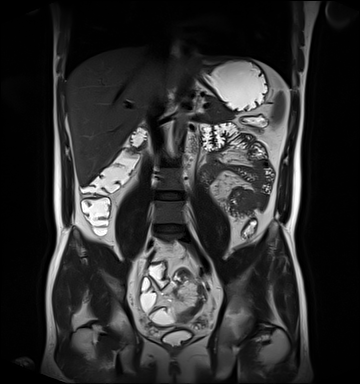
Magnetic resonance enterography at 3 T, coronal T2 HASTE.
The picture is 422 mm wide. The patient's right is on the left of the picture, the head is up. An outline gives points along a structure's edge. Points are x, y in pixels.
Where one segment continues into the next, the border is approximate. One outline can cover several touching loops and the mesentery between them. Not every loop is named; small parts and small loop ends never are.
This slice shows the stomach on the patient's left, the duodenum on the patient's right, the small intestine on both sides of the midline, the ascending colon on the patient's right, the transverse colon on the patient's right, the descending colon on the patient's left, the sigmoid colon and the rectum.
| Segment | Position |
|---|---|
| stomach | outline (228, 59) (248, 59) (256, 62) (262, 68) (268, 80) (269, 90) (264, 102) (258, 107) (249, 111) (235, 112) (229, 109) (201, 82) (200, 74) (204, 70) |
| duodenum | outline (140, 124) (144, 124) (148, 130) (148, 138) (143, 149) (135, 149) (129, 145) (128, 138) (134, 128) |
| small intestine | outline (181, 266) (187, 267) (192, 276) (201, 282) (206, 292) (205, 301) (201, 310) (196, 312) (188, 320) (178, 320) (167, 327) (158, 326) (149, 319) (140, 306) (139, 291) (141, 279) (144, 276) (149, 277) (151, 284) (157, 294) (156, 307) (170, 307) (173, 309) (176, 315) (179, 315) (187, 309) (193, 307) (198, 299) (198, 287) (195, 283) (186, 281) (177, 284) (173, 281) (173, 273); outline (225, 121) (234, 122) (243, 133) (250, 133) (257, 140) (262, 142) (267, 150) (269, 161) (275, 171) (275, 178) (265, 209) (262, 212) (256, 211) (252, 215) (241, 219) (234, 219) (229, 215) (221, 204) (221, 201) (228, 197) (234, 187) (242, 186) (250, 189) (251, 185) (248, 182) (229, 171) (222, 172) (208, 186) (206, 186) (199, 178) (200, 168) (206, 158) (206, 152) (200, 143) (199, 126) (202, 123) (215, 124), not counting the area inside outline (226, 151) (241, 151) (243, 152) (248, 162) (248, 164) (238, 164) (237, 163) (226, 163) (225, 162) (223, 162) (222, 161) (222, 156) (223, 155) (223, 153) |
| ascending colon | outline (114, 159) (120, 165) (132, 169) (132, 171) (130, 177) (123, 185) (108, 195) (111, 208) (107, 233) (98, 236) (92, 231) (80, 209) (79, 187) (86, 186) |
| transverse colon | outline (123, 148) (132, 149) (139, 153) (140, 159) (135, 167) (131, 168) (116, 161) (116, 155) (118, 154) (119, 150) |
| descending colon | outline (258, 114) (263, 115) (268, 121) (268, 124) (260, 131) (240, 122) (240, 118) (242, 116); outline (253, 215) (257, 219) (256, 231) (249, 239) (244, 239) (240, 233) (241, 230) |
| sigmoid colon | outline (160, 260) (167, 262) (166, 272) (169, 278) (169, 282) (162, 289) (159, 289) (156, 286) (147, 273) (149, 264) |
| rectum | outline (175, 328) (189, 329) (192, 331) (193, 336) (187, 342) (178, 347) (172, 347) (163, 343) (161, 341) (161, 337) (166, 332) |